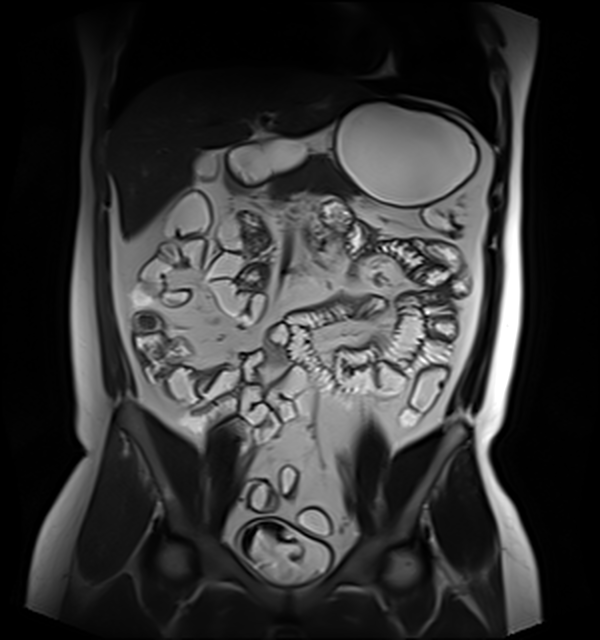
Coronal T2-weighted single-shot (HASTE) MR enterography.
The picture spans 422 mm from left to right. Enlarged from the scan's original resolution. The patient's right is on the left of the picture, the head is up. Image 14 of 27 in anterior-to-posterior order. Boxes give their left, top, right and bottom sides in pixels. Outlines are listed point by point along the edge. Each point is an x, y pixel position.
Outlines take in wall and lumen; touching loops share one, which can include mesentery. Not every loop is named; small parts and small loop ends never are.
Seen on this image: the stomach on both sides of the midline, the duodenum on both sides of the midline, the small intestine on both sides of the midline, the cecum to the right of the midline, the ascending colon to the right of the midline, the transverse colon on both sides of the midline, the descending colon to the left of the midline and the sigmoid colon on both sides of the midline.
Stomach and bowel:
- Stomach: box left=224, top=136, right=307, bottom=187; box left=332, top=100, right=481, bottom=209
- Duodenum: outline (224, 166) (234, 182) (247, 184) (253, 188) (253, 191) (247, 195) (230, 193) (222, 183) (222, 168); box left=318, top=200, right=355, bottom=237
- Small intestine: outline (240, 210) (257, 212) (273, 236) (271, 277) (265, 288) (267, 309) (255, 325) (240, 329) (231, 317) (222, 313) (208, 289) (204, 274) (195, 267) (172, 269) (167, 274) (168, 288) (191, 288) (193, 297) (185, 305) (166, 307) (159, 299) (153, 302) (153, 307) (142, 305) (134, 309) (130, 305) (130, 290) (136, 283) (136, 274) (140, 266) (154, 255) (158, 244) (179, 244) (194, 238) (211, 240) (216, 230) (222, 224) (233, 222); outline (356, 218) (369, 224) (380, 238) (445, 240) (459, 248) (459, 267) (471, 278) (471, 293) (455, 302) (461, 331) (453, 344) (449, 367) (424, 365) (409, 374) (405, 389) (399, 395) (360, 395) (351, 398) (349, 407) (341, 399) (312, 391) (303, 398) (297, 417) (284, 423) (277, 437) (259, 445) (252, 443) (247, 451) (240, 449) (240, 444) (248, 437) (246, 424) (237, 417) (214, 423) (203, 433) (188, 431) (180, 423) (186, 408) (168, 397) (160, 383) (165, 382) (172, 370) (180, 365) (179, 361) (172, 363) (172, 358) (166, 353) (172, 338) (182, 332) (191, 338) (193, 361) (189, 365) (194, 368) (201, 370) (224, 362) (235, 364) (238, 352) (259, 348) (266, 339) (266, 330) (290, 310) (315, 306) (342, 294) (383, 296) (389, 302) (387, 309) (369, 319) (344, 319) (313, 330) (311, 343) (319, 357) (329, 364) (332, 352) (338, 346) (363, 346) (384, 322) (396, 319) (394, 298) (400, 292) (420, 289) (404, 275) (398, 262) (385, 253) (374, 253) (359, 260) (359, 287) (344, 279) (346, 266) (352, 265) (344, 247) (344, 236), excluding the area inside outline (284, 366) (287, 367) (277, 377) (272, 377) (271, 379) (267, 380) (267, 387) (264, 389) (264, 382) (266, 381) (266, 378) (260, 373) (260, 368) (262, 370) (277, 370) (278, 368) (283, 368)
- Cecum: box left=142, top=352, right=171, bottom=383
- Ascending colon: box left=130, top=308, right=167, bottom=355
- Transverse colon: box left=164, top=190, right=213, bottom=241; box left=420, top=206, right=461, bottom=239
- Descending colon: box left=406, top=366, right=451, bottom=413
- Sigmoid colon: box left=240, top=478, right=279, bottom=515; box left=276, top=464, right=299, bottom=501; box left=296, top=506, right=333, bottom=537; outline (406, 402) (413, 404) (420, 414) (425, 414) (413, 427) (402, 427) (398, 423) (398, 414)